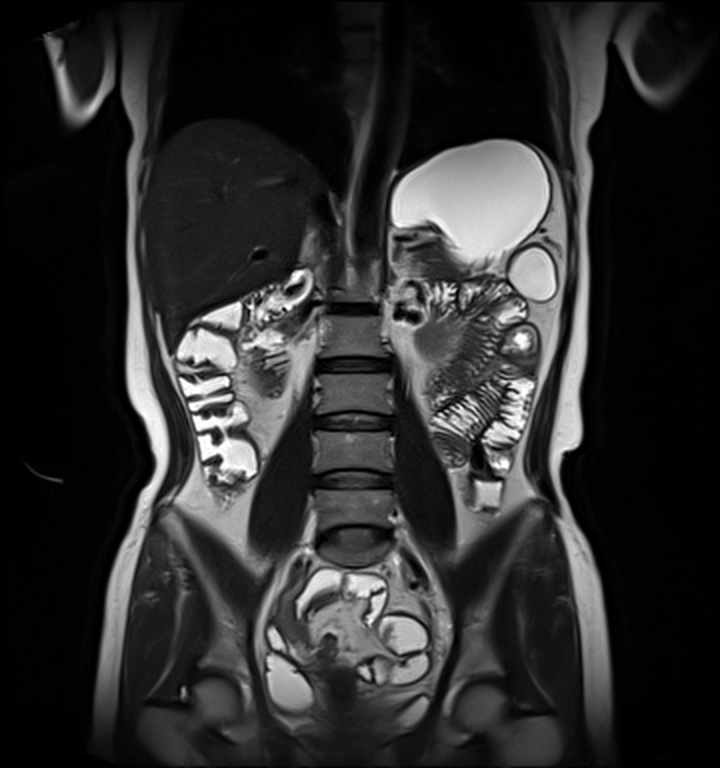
Coronal T2-weighted single-shot (HASTE) MR enterography.
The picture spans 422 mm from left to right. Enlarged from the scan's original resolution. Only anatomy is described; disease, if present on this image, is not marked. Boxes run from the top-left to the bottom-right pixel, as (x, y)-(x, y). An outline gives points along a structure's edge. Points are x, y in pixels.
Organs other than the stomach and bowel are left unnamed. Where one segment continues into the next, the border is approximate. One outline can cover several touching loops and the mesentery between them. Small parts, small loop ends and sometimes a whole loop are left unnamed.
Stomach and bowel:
- Stomach: box (388, 138)-(551, 271)
- Duodenum: outline (300, 266) (313, 268) (317, 279) (313, 295) (283, 320) (283, 329) (291, 338) (291, 371) (280, 383) (265, 367) (242, 361) (242, 348) (238, 347) (238, 330) (246, 315) (242, 296) (265, 290) (270, 284) (281, 284)
- Small intestine (jejunum and ileum): box (264, 622)-(319, 721); outline (320, 570) (389, 576) (389, 601) (385, 611) (377, 616) (375, 629) (364, 623) (364, 602) (359, 595) (344, 599) (336, 593) (321, 613) (305, 620) (307, 625) (300, 625) (294, 619) (290, 611) (294, 598) (300, 595) (306, 576) (309, 574) (311, 578); box (352, 648)-(435, 689); box (420, 276)-(541, 473)
- Ascending colon: box (172, 300)-(261, 489)
- Descending colon: outline (474, 440) (479, 442) (483, 463) (496, 476) (507, 478) (505, 503) (501, 511) (493, 515) (476, 515) (464, 497) (464, 474) (470, 469) (470, 448); outline (532, 242) (543, 244) (557, 266) (559, 289) (551, 303) (524, 301) (522, 294) (502, 277) (506, 262) (518, 246)
- Sigmoid colon: box (372, 610)-(431, 657)